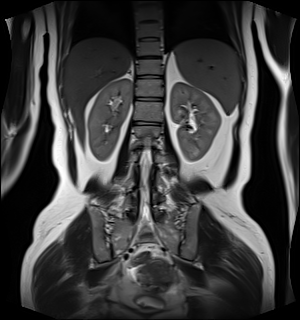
Bowel MRI (enterography), T2-weighted, coronal plane.
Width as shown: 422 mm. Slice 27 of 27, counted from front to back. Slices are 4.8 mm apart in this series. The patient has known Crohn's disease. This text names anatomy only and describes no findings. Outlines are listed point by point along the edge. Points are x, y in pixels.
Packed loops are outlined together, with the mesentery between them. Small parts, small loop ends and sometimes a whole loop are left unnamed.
The sigmoid colon lies at outline (145, 251) (149, 251) (150, 256) (141, 264) (132, 266) (130, 264) (130, 261) (140, 253).
Rectum: outline (138, 295) (155, 297) (164, 302) (165, 307) (161, 309) (144, 309) (140, 305) (132, 300) (134, 296).